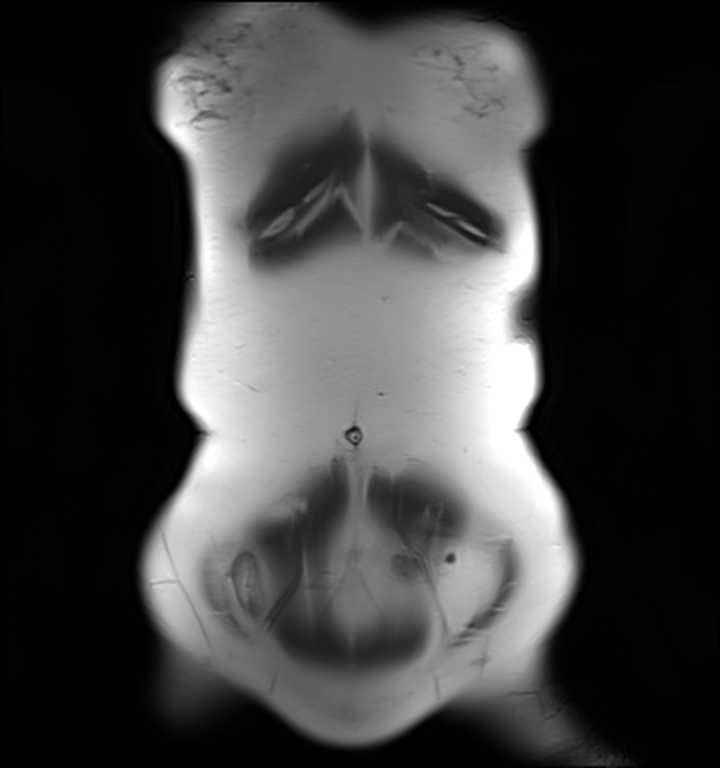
Coronal T2-weighted MRI of the abdomen and pelvis (MR enterography).
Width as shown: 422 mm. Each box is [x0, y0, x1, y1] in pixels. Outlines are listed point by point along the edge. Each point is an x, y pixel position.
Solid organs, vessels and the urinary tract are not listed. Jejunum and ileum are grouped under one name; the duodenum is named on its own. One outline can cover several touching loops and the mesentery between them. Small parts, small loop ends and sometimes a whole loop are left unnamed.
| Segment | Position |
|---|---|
| small intestine | box [226, 550, 263, 617] |